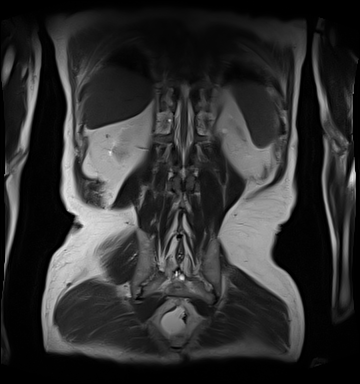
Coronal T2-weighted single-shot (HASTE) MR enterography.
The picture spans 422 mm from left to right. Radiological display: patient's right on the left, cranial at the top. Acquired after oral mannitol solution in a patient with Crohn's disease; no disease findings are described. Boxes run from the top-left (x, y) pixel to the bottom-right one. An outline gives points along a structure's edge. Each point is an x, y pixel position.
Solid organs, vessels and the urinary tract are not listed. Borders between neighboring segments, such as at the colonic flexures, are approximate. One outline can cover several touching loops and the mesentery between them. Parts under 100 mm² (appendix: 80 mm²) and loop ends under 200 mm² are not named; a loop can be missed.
The slice passes through the rectum.
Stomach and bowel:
- Rectum: box (159, 305) to (186, 335)